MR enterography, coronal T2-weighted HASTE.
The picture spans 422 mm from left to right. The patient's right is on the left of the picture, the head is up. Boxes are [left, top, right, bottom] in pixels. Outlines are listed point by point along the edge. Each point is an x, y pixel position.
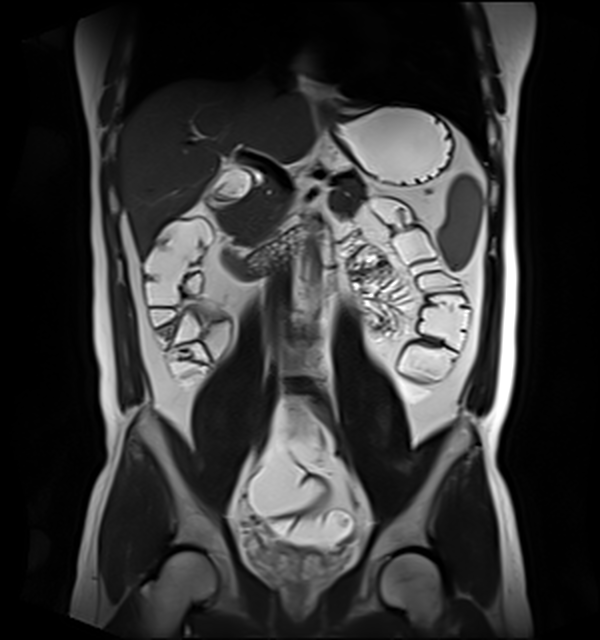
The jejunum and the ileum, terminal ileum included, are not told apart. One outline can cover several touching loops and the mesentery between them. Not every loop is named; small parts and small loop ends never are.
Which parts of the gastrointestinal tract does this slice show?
Seen on this image: the stomach to the left of the midline, the duodenum, the small bowel on both sides of the midline, the cecum to the right of the midline, the ascending colon to the right of the midline, the transverse colon to the left of the midline, the descending colon to the left of the midline, the sigmoid colon on both sides of the midline and the rectum.
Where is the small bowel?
Box [160, 306, 231, 377]; box [182, 268, 205, 299]; outline 352,230 359,230 370,244 377,246 409,286 411,301 399,318 401,331 397,337 376,339 366,325 358,294 350,289 340,246.
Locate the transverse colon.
Box [368, 194, 403, 227].
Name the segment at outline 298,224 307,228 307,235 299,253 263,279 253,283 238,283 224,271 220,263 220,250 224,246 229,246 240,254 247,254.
Duodenum.
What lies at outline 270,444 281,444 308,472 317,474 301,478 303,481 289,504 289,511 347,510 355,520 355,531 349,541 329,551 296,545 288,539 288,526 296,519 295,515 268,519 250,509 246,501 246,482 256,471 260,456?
Sigmoid colon.
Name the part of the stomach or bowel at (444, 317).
Descending colon.